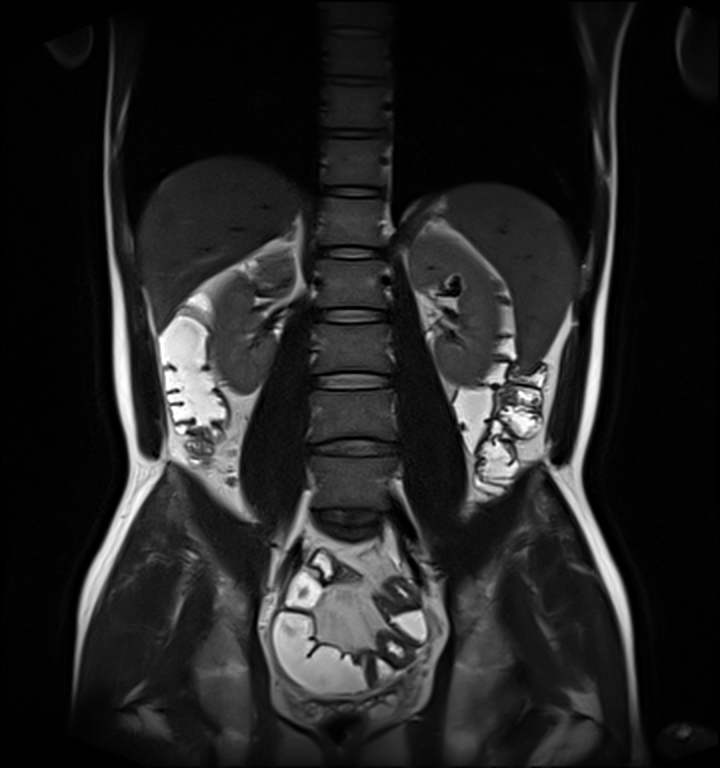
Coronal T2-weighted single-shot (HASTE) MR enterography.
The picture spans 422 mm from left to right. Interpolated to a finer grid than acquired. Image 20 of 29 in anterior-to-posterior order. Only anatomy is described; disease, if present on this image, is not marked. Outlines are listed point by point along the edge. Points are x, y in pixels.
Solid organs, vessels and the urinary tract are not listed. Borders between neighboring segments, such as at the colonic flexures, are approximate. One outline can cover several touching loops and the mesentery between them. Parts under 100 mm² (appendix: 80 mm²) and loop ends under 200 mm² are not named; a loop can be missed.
This slice shows the small intestine on both sides of the midline, the ascending colon on the patient's right, the descending colon on the patient's left, the sigmoid colon and the rectum.
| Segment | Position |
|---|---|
| small intestine | outline 318,548 359,570 363,581 334,581 323,588 323,595 313,608 317,641 346,652 379,652 395,672 389,679 355,695 326,697 300,687 280,669 272,653 270,620 280,607 290,580; outline 518,362 524,366 540,362 547,366 541,425 531,439 515,442 517,469 511,485 482,499 474,491 476,458 492,433 498,390 |
| ascending colon | outline 196,290 203,290 213,304 209,363 231,410 229,423 213,444 209,461 199,439 194,437 184,443 172,427 156,345 158,332 |
| descending colon | outline 502,326 511,328 517,357 507,370 505,383 495,392 495,409 485,437 475,453 468,453 450,400 458,386 475,384 484,375 492,361 494,338 |
| sigmoid colon | outline 390,576 407,580 419,596 429,624 429,639 415,648 411,661 403,667 392,667 376,643 380,632 400,637 384,621 372,599 |
| rectum | outline 344,712 361,714 365,718 365,729 357,741 347,747 338,747 322,731 322,722 |